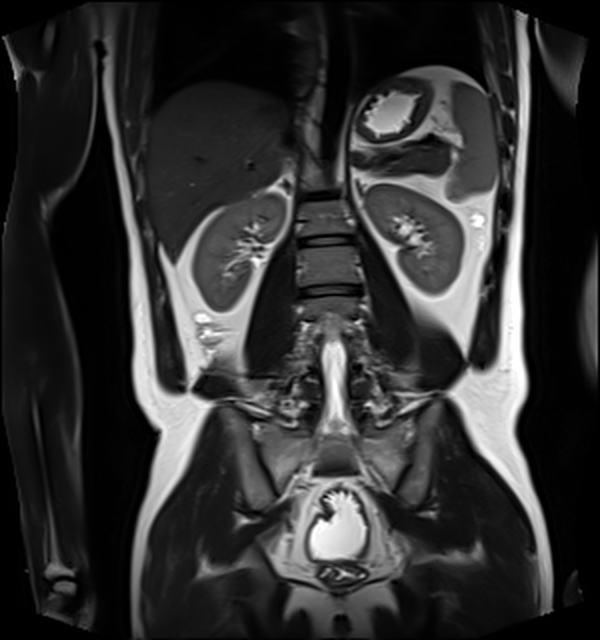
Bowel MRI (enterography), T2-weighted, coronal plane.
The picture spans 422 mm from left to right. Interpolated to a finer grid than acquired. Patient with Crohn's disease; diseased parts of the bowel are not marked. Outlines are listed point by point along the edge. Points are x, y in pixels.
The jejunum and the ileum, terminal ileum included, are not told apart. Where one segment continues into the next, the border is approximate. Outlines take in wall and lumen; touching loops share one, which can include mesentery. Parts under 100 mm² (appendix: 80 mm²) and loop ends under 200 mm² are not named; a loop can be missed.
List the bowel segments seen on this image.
The slice passes through the stomach, the ascending colon on the right side, the sigmoid colon and the rectum.
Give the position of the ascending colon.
Outline (194, 310) (205, 310) (213, 323) (223, 330) (225, 337) (215, 345) (202, 345) (196, 339) (198, 324) (192, 319).
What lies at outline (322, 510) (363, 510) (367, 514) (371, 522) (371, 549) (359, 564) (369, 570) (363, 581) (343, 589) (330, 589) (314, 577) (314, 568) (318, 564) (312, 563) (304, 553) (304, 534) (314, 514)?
Rectum.
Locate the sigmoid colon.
Outline (338, 482) (343, 482) (346, 488) (357, 492) (365, 504) (365, 511) (322, 509) (318, 498) (324, 490).
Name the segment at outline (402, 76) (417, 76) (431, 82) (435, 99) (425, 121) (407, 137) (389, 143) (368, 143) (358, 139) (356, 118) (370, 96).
Stomach.